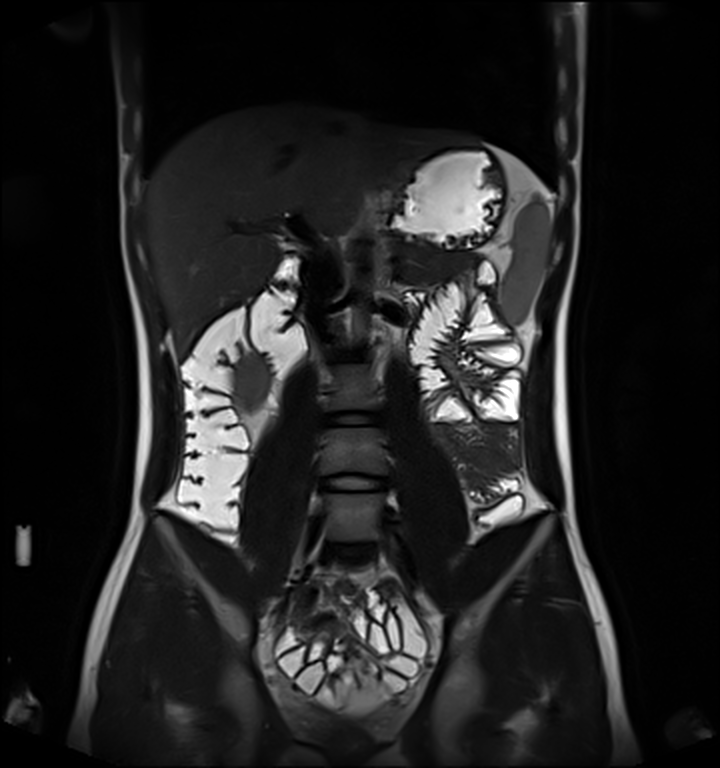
Coronal T2-weighted MRI of the abdomen and pelvis (MR enterography).
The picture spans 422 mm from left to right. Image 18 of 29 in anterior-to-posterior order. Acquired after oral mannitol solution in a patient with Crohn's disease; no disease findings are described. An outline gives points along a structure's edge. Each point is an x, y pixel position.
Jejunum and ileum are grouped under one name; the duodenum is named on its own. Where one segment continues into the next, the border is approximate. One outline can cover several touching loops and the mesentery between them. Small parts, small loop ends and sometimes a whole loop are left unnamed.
The slice passes through the stomach on the patient's left, the duodenum on the patient's right, the small intestine on both sides of the midline, the cecum on the patient's right, the ascending colon on the patient's right, the descending colon on the patient's left, the sigmoid colon on the patient's left and the rectum.
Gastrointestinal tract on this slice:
- Stomach: outline (462, 146) (491, 150) (505, 174) (505, 213) (495, 235) (473, 249) (446, 251) (390, 231) (386, 225) (388, 214) (396, 207) (400, 190) (414, 168) (444, 148)
- Duodenum: outline (286, 252) (297, 252) (303, 258) (303, 281) (295, 317) (305, 326) (311, 349) (303, 361) (278, 379) (248, 345) (244, 324) (246, 306) (268, 283) (276, 262)
- Small intestine: outline (384, 578) (393, 578) (399, 584) (425, 628) (429, 653) (421, 664) (419, 677) (403, 693) (365, 713) (326, 709) (300, 693) (278, 671) (272, 644) (282, 631) (286, 616) (302, 601) (300, 590) (304, 586) (317, 594) (311, 619) (337, 612) (345, 631) (351, 634) (346, 612) (336, 603) (332, 586) (342, 594) (353, 594), excluding the area inside outline (318, 630) (323, 630) (326, 634) (329, 634) (329, 637) (326, 637) (323, 633) (316, 633) (309, 639) (304, 639) (304, 636) (309, 636) (312, 632) (317, 632); outline (446, 280) (457, 280) (470, 296) (479, 296) (482, 292) (478, 288) (483, 288) (497, 317) (513, 328) (523, 348) (519, 364) (519, 373) (523, 374) (519, 420) (521, 487) (477, 509) (464, 491) (444, 440) (424, 415) (416, 372) (406, 351) (406, 334) (426, 301) (426, 290), excluding the area inside outline (444, 356) (449, 356) (451, 358) (451, 361) (457, 370) (457, 377) (454, 377) (442, 363) (442, 358)
- Cecum: outline (228, 510) (237, 512) (241, 518) (241, 529) (233, 543) (204, 535) (192, 523) (200, 514) (219, 516)
- Ascending colon: outline (238, 306) (245, 308) (245, 321) (239, 332) (243, 353) (235, 364) (231, 397) (251, 436) (251, 461) (241, 486) (239, 513) (233, 509) (219, 515) (200, 513) (190, 521) (178, 511) (174, 501) (184, 445) (178, 364) (212, 320)
- Descending colon: outline (482, 258) (487, 258) (497, 270) (495, 285) (499, 294) (499, 311) (505, 319) (494, 309) (488, 292) (474, 283) (474, 270); outline (514, 492) (523, 494) (527, 505) (517, 517) (508, 521) (508, 512) (494, 506)
- Sigmoid colon: outline (490, 506) (505, 510) (507, 521) (493, 527) (476, 525) (472, 519) (474, 510)
- Rectum: outline (324, 720) (345, 720) (357, 726) (367, 734) (369, 745) (355, 755) (338, 755) (312, 733) (312, 726)